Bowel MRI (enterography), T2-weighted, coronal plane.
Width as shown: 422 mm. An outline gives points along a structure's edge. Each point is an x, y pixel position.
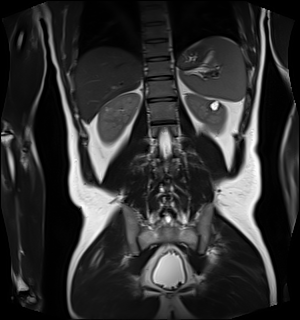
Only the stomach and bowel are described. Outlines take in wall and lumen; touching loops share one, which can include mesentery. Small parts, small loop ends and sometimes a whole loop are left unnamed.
This slice shows the stomach and the rectum.
{"stomach": "outline 198,46 205,46 208,49 208,55 203,62 192,69 180,69 177,65 179,56", "rectum": "outline 170,249 174,249 182,257 187,274 187,280 175,290 166,290 156,286 150,277 151,271 158,257"}